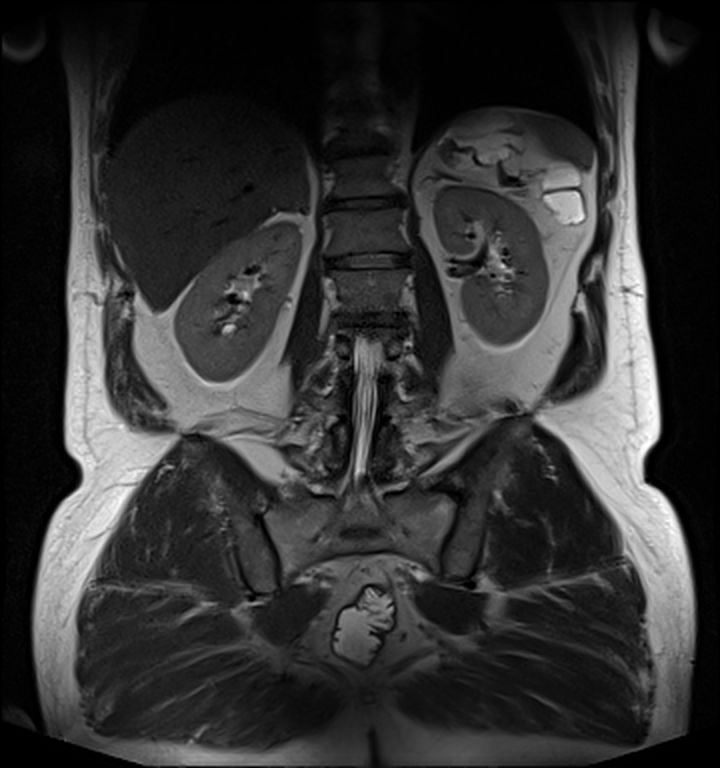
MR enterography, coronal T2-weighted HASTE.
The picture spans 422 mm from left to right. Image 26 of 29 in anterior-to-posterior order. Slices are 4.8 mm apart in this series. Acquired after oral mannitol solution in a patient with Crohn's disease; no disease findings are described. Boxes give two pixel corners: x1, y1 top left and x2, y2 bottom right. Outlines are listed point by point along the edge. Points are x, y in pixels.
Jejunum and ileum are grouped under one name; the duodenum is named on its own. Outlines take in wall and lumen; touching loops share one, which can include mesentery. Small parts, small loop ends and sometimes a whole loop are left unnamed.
The slice passes through the stomach to the left of the midline, the transverse colon to the left of the midline, the descending colon to the left of the midline and the rectum.
Stomach: box x1=440 y1=110 x2=527 y2=171.
The transverse colon is seen at box x1=540 y1=162 x2=583 y2=193.
Descending colon: box x1=540 y1=190 x2=587 y2=225.
The rectum is seen at box x1=330 y1=582 x2=397 y2=673.